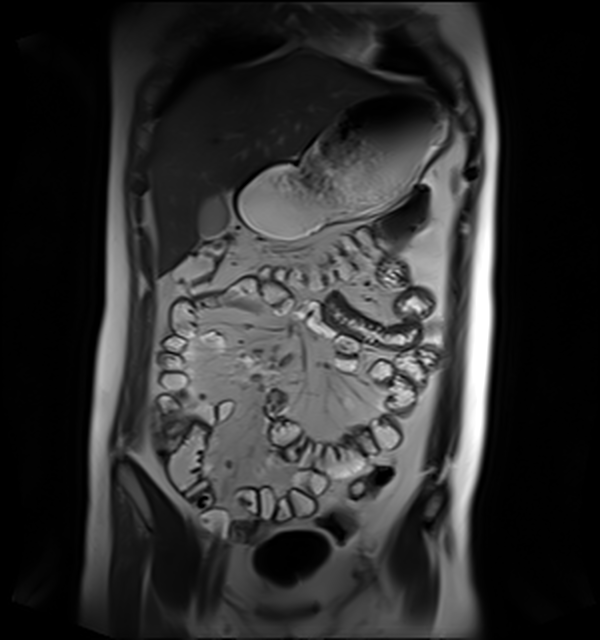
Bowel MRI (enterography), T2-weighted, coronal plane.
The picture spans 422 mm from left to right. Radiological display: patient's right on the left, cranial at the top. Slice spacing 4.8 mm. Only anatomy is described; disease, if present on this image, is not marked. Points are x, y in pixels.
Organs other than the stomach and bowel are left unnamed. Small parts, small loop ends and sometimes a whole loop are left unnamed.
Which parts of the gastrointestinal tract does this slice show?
This slice shows the stomach on both sides, the small intestine on both sides, the transverse colon on both sides and the sigmoid colon.
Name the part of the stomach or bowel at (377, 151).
Stomach.
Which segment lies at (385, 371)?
Small intestine.
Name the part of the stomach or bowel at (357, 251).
Transverse colon.
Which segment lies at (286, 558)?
Sigmoid colon.